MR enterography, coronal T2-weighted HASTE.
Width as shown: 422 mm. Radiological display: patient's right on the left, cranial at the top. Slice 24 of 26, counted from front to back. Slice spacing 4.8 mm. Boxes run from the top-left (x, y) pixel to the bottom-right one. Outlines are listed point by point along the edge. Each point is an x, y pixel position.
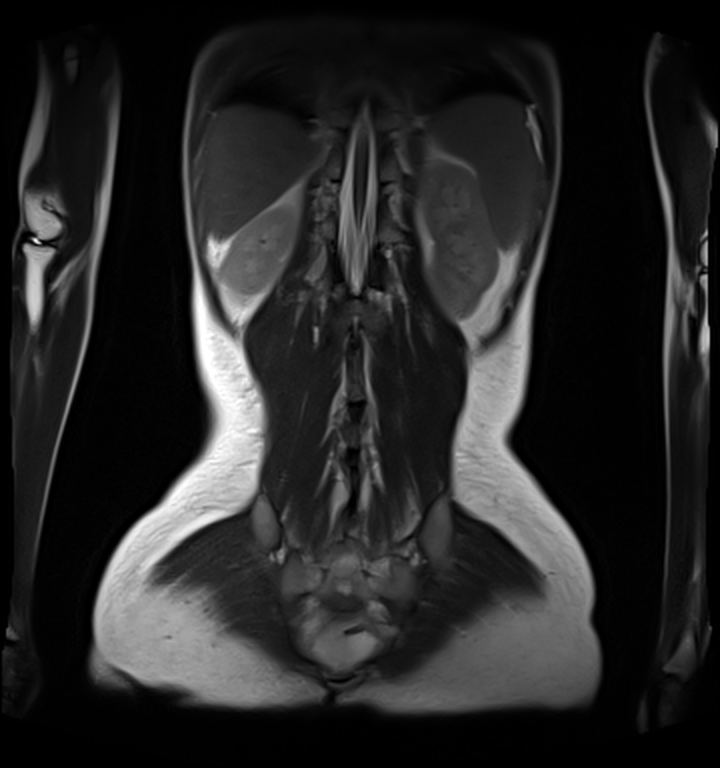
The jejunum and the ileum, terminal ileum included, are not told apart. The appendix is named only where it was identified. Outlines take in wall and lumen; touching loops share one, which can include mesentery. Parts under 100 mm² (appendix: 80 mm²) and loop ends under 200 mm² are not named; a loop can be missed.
Seen on this image: the rectum.
The rectum occupies box (300, 612) to (379, 675).